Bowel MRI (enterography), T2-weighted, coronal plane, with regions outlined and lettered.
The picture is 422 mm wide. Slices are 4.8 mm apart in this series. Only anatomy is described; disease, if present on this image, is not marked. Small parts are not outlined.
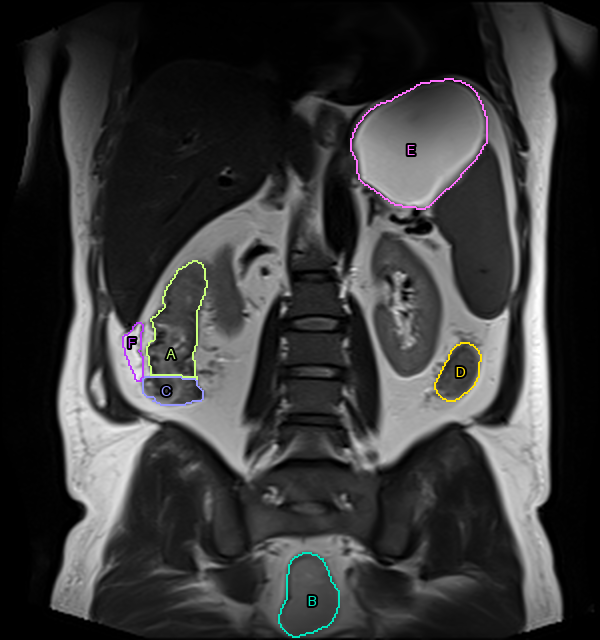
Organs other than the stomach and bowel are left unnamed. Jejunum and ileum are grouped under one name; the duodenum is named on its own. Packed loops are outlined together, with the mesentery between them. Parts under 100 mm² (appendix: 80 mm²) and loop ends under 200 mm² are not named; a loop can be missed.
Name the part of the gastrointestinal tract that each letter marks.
A: ascending colon
B: rectum
C: cecum
D: descending colon
E: stomach
F: jejunum/ileum